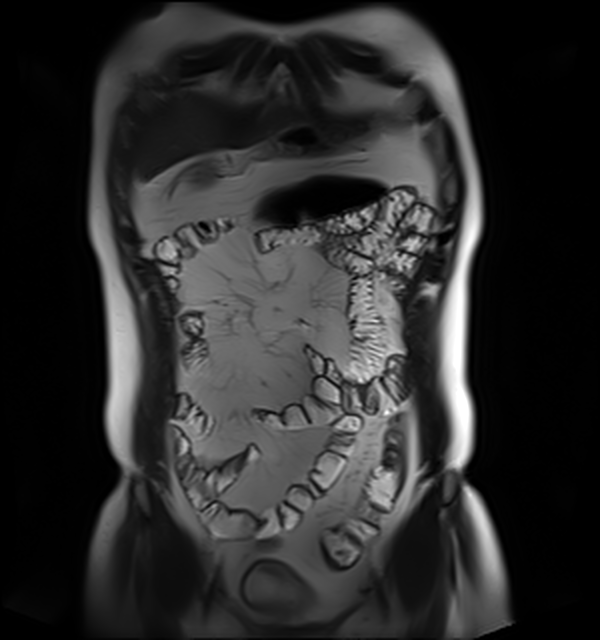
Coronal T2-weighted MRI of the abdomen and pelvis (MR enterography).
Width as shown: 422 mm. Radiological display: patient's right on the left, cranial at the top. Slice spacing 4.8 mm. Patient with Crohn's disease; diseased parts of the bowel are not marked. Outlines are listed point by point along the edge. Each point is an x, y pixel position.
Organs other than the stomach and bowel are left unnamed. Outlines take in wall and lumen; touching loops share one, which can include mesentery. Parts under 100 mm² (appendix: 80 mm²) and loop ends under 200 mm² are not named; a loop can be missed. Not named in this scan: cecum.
This slice shows the stomach on both sides, the small intestine on both sides, the transverse colon, the descending colon on the left side and the sigmoid colon on the left side.
The stomach appears in 2 parts: outline 206,162 219,166 219,177 211,189 198,189 192,183 192,174 196,166; outline 356,114 377,114 381,118 381,135 371,147 323,157 262,159 258,155 260,146 292,128 315,128 318,124.
Small intestine, 3 separate parts: outline 190,218 227,218 231,227 213,245 200,247 191,259 181,260 181,271 177,274 179,289 173,294 179,302 179,311 172,315 160,272 154,267 154,244 162,236 171,238 172,230; outline 404,184 415,186 419,199 435,210 435,229 419,260 409,301 400,305 388,284 376,277 373,280 373,305 387,328 389,343 385,355 403,356 401,377 407,388 407,397 389,415 361,414 363,427 355,436 345,469 325,495 305,510 295,529 280,531 265,539 214,539 186,499 174,469 174,444 168,419 170,396 176,390 187,392 215,420 209,435 191,440 193,457 227,458 219,469 224,474 239,472 237,479 217,499 228,508 245,508 259,514 281,502 292,484 308,481 308,472 316,456 330,439 330,428 310,425 292,431 272,427 254,419 252,412 258,408 279,412 310,393 314,374 302,351 304,344 309,344 326,358 331,358 338,368 343,368 348,363 352,337 346,319 350,276 343,269 330,265 309,243 280,245 271,253 262,253 252,245 252,236 264,228 299,228 329,222 377,202 388,190; outline 188,310 203,312 205,329 201,335 209,346 205,363 195,371 184,369 178,353 184,334 176,320.
The transverse colon occupies outline 314,174 375,178 387,186 387,191 383,197 361,209 342,213 317,225 264,227 254,233 254,206 268,190.
The descending colon lies at outline 398,412 403,412 409,420 409,455 405,459 384,455 380,451 386,422.
The sigmoid colon is seen at outline 382,454 402,460 407,458 405,485 393,511 379,518 381,531 363,546 359,561 345,571 334,571 322,557 320,536 324,530 341,524 356,513 366,476 382,459.